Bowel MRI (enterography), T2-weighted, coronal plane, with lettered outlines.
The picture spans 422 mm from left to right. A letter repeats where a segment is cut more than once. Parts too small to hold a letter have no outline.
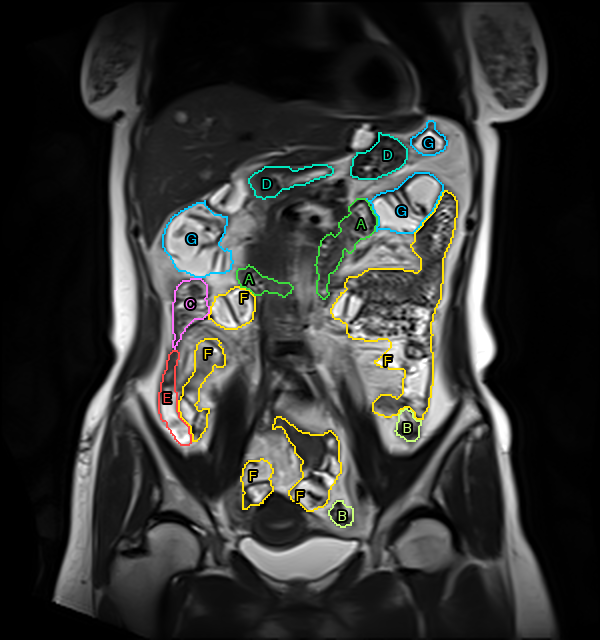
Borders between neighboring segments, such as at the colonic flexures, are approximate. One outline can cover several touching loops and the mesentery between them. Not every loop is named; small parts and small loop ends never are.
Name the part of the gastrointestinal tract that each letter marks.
A: duodenum
B: sigmoid colon
C: ascending colon
D: stomach
E: cecum
F: small intestine
G: transverse colon